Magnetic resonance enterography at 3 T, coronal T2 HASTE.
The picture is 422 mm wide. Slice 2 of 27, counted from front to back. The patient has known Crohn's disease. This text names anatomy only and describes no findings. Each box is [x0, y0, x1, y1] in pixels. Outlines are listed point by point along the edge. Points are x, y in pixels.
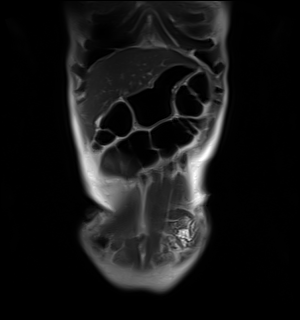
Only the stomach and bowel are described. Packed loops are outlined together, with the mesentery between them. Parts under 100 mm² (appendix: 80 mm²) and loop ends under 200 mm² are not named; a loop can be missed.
This slice shows the stomach, the small intestine to the left of the midline and the transverse colon on both sides of the midline.
{"stomach": "outline 190,61 196,62 198,68 174,91 172,96 172,115 158,121 149,127 140,126 135,119 130,105 125,100 125,97 149,85 155,77 166,67 172,64", "small intestine": "outline 185,213 189,213 195,222 196,230 193,243 182,249 169,248 166,252 161,252 160,248 166,242 166,237 171,230 171,224 175,221 178,221", "transverse colon": "outline 200,72 204,72 207,75 210,98 206,103 203,104 201,114 196,117 197,119 202,121 202,123 197,129 197,133 193,137 192,141 179,148 170,157 159,157 154,163 145,166 140,170 135,177 125,177 115,173 105,173 102,170 102,159 105,152 109,148 114,147 125,137 116,135 111,141 104,144 99,151 93,149 91,146 97,142 95,137 99,130 100,121 103,115 116,102 125,102 133,118 132,132 137,130 148,131 163,121 180,117 174,101 176,91 180,86 186,84 192,76"}